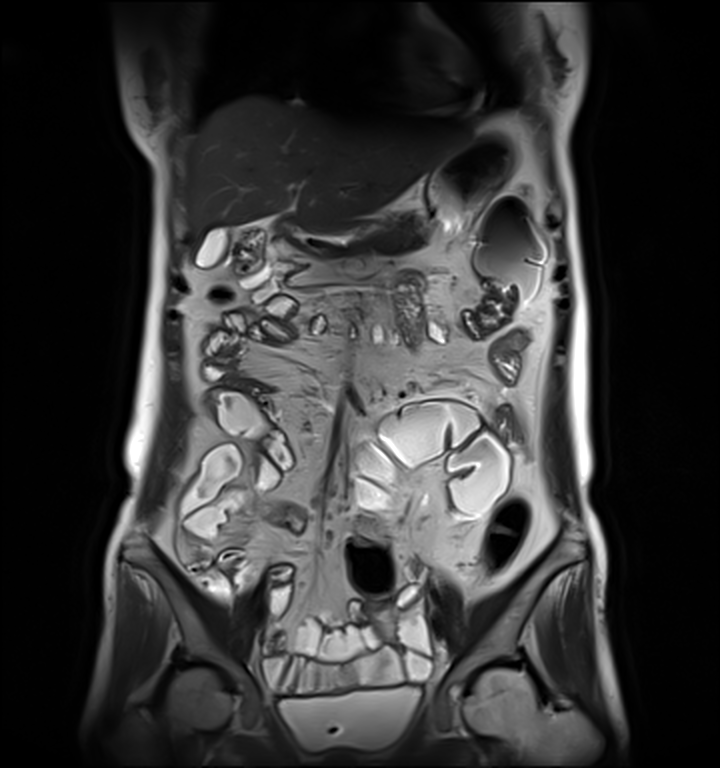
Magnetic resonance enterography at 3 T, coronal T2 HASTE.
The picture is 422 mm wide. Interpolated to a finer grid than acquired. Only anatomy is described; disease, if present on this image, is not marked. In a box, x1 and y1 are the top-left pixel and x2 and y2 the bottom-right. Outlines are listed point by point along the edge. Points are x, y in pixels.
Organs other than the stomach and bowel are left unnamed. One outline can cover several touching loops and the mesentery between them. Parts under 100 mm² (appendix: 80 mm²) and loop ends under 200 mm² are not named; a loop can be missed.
The slice passes through the stomach on both sides of the midline, the small bowel on both sides of the midline, the transverse colon on both sides of the midline, the descending colon to the left of the midline and the sigmoid colon.
Gastrointestinal tract on this slice:
- Stomach: outline 284,214 291,214 298,224 320,232 339,230 388,214 399,216 399,223 395,229 372,239 363,249 326,257 306,253 274,233 272,224; box x1=424 y1=132 x2=515 y2=237
- Small bowel: outline 234,308 257,310 264,318 287,320 295,316 303,324 303,333 283,347 248,341 239,360 239,369 246,376 273,386 273,403 279,412 277,423 287,434 295,465 275,489 253,494 251,511 234,513 227,520 213,540 213,549 217,552 228,546 241,548 258,574 276,562 295,566 291,605 277,622 290,640 306,616 329,614 334,620 345,620 350,598 389,602 406,581 406,566 417,562 425,568 421,591 435,644 435,669 425,683 358,687 317,695 284,695 268,689 260,673 260,636 270,623 264,582 258,581 231,599 218,599 174,555 176,500 202,454 230,439 218,429 202,401 208,386 198,368 202,338 224,312, minus the area inside outline 236,440 247,442 253,448 253,481 251,482 251,489 236,483 246,467 244,450 and outline 386,608 393,614 393,639 386,639 374,617; box x1=268 y1=502 x2=309 y2=535; box x1=392 y1=272 x2=425 y2=347; outline 500,402 509,402 527,428 527,457 500,441 484,421; box x1=488 y1=326 x2=531 y2=389
- Transverse colon: outline 248,228 263,228 267,232 265,257 273,273 279,276 279,293 291,296 297,302 295,315 287,319 266,313 263,303 252,303 250,294 238,287 234,274 226,265 234,244; box x1=462 y1=194 x2=549 y2=341
- Descending colon: box x1=488 y1=498 x2=531 y2=527
- Sigmoid colon: outline 430,398 457,400 477,410 485,422 483,429 511,448 515,456 513,481 489,513 466,519 448,509 445,455 417,469 400,467 391,488 391,511 381,514 397,564 397,585 389,601 370,601 350,585 344,559 346,538 360,513 354,501 354,452 360,444 374,439 382,416 408,402; box x1=480 y1=526 x2=529 y2=577